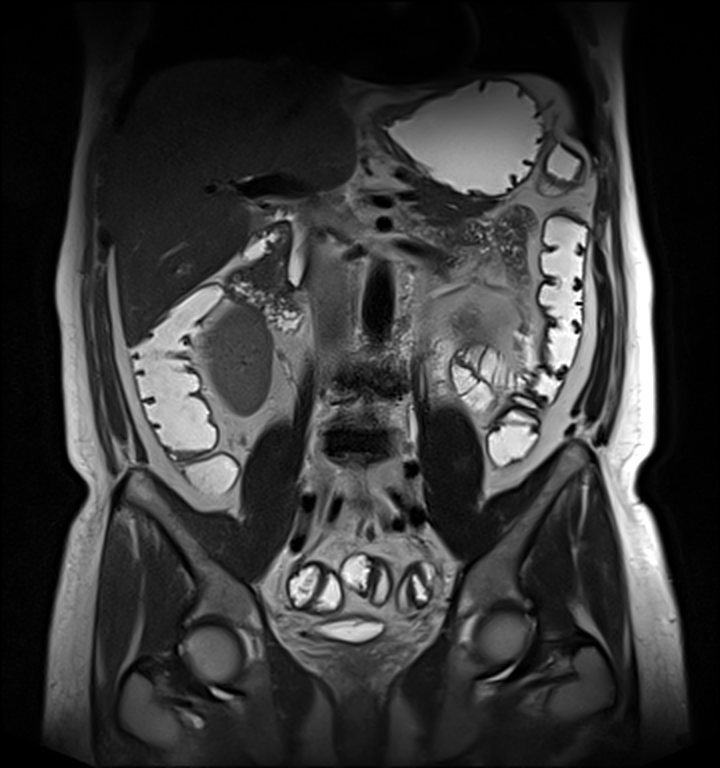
Coronal T2-weighted MRI of the abdomen and pelvis (MR enterography).
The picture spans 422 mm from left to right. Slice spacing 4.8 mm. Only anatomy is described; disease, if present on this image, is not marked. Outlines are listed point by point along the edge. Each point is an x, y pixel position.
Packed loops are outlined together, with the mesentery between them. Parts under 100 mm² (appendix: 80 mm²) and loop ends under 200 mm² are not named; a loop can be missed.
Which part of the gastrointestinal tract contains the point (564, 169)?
Transverse colon.
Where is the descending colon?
Outline 560,208 583,216 589,224 579,353 565,374 561,393 541,418 541,429 529,423 492,427 490,422 496,412 510,405 508,396 521,392 532,377 532,370 540,365 544,331 536,307 540,232 544,220.
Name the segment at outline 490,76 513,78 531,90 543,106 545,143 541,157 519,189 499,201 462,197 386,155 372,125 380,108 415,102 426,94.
Stomach.
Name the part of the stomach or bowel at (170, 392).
Ascending colon.
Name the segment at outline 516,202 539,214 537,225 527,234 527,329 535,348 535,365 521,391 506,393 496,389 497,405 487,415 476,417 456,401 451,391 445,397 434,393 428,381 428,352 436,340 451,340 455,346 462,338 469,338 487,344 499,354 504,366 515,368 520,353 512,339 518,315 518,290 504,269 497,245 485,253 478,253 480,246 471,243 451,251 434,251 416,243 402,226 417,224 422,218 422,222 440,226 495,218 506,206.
Small intestine.
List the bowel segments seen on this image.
Seen on this image: the stomach, the duodenum on the patient's right, the small intestine on the patient's left, the cecum on the patient's right, the ascending colon on the patient's right, the transverse colon on both sides of the midline, the descending colon on the patient's left and the sigmoid colon on both sides of the midline.